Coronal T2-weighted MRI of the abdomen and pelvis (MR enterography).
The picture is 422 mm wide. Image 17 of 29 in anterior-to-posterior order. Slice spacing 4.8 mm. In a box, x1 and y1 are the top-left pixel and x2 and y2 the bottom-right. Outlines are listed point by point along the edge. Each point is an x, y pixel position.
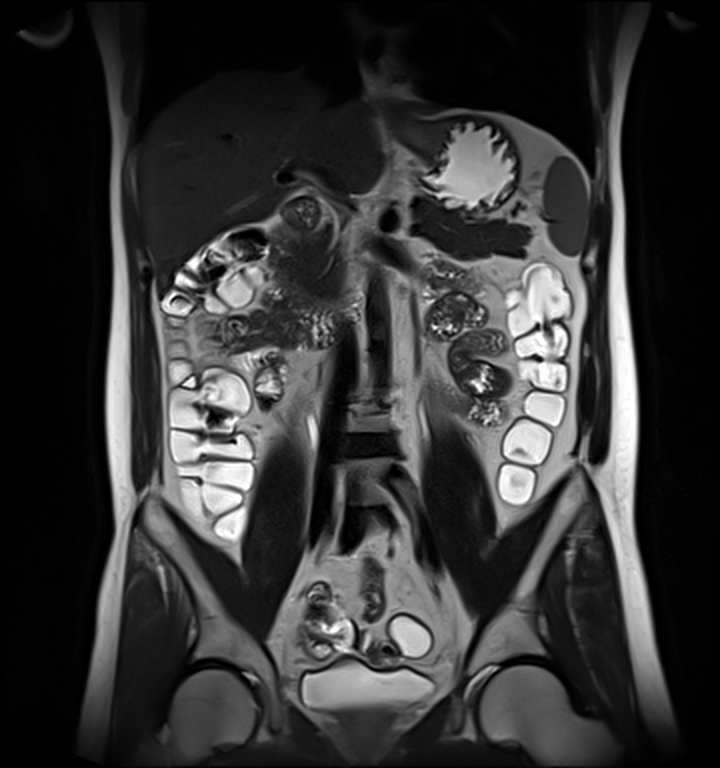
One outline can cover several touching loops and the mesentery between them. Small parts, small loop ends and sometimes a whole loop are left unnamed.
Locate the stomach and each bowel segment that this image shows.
The stomach lies in 2 separate regions: box x1=282 y1=200 x2=303 y2=231; box x1=416 y1=114 x2=521 y2=213.
Duodenum, 2 separate parts: outline 276,228 287,234 287,253 277,266 278,274 297,284 302,292 326,308 345,310 360,294 363,296 361,319 344,321 337,330 335,343 327,349 310,347 308,332 298,316 274,299 274,278 262,258 266,253 268,234; outline 298,196 313,196 321,206 319,221 309,231 304,231 298,202 292,201.
The small intestine appears in 4 parts: outline 266,292 299,324 305,347 285,352 287,381 283,395 269,411 262,411 254,405 252,374 238,369 219,345 206,339 206,334 214,327 214,316 226,312 247,314 262,303; outline 316,580 329,584 337,607 346,616 389,646 397,658 391,667 374,669 355,657 314,661 298,647 296,630 304,617 302,590; box x1=362 y1=560 x2=385 y2=623; box x1=418 y1=258 x2=513 y2=427.
The cecum is seen at outline 242,506 247,508 247,525 241,537 237,541 218,539 210,531 210,522 206,518 219,518.
The ascending colon lies at outline 242,228 261,228 267,234 263,257 239,266 239,273 253,284 253,299 221,315 212,315 198,305 183,324 183,341 195,367 221,364 241,370 251,384 253,398 251,411 237,424 255,448 253,485 241,507 219,517 204,517 182,503 176,468 168,453 166,338 160,302 172,289 174,274 192,254 224,232.
The transverse colon is seen at outline 242,264 255,264 263,274 263,281 254,285 240,273.
The descending colon is seen at box x1=496 y1=258 x2=573 y2=505.
The sigmoid colon is seen at box x1=384 y1=612 x2=435 y2=659.